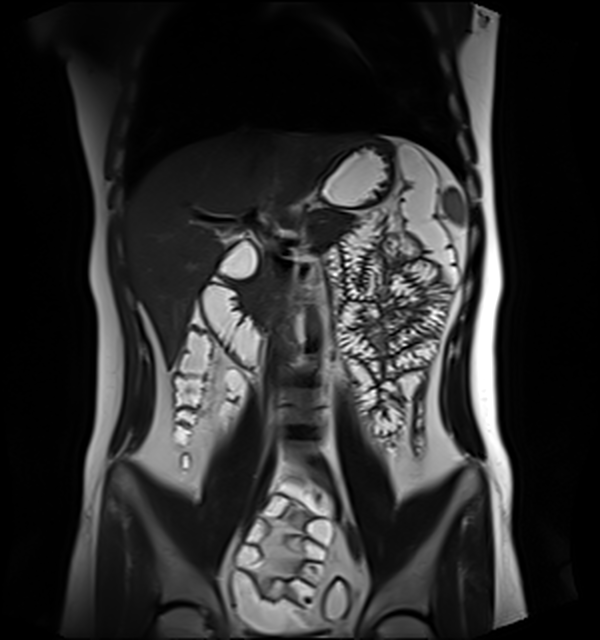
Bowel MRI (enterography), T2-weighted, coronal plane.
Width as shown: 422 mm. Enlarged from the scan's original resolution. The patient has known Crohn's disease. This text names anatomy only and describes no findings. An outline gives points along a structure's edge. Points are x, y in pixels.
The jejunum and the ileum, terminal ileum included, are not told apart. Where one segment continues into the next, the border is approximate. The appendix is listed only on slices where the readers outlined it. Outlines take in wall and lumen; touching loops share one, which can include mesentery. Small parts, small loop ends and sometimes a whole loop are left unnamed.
Seen on this image: the stomach to the left of the midline, the duodenum on both sides of the midline, the jejunum/ileum on both sides of the midline, the appendix to the right of the midline, the ascending colon to the right of the midline, the transverse colon to the left of the midline, the descending colon to the left of the midline and the sigmoid colon to the left of the midline.
The stomach lies at outline (378, 138) (389, 140) (395, 146) (395, 183) (389, 195) (371, 207) (351, 211) (322, 203) (318, 199) (320, 182) (336, 162) (352, 148).
Duodenum, 2 separate parts: outline (244, 238) (249, 238) (259, 250) (259, 269) (253, 277) (232, 281) (231, 285) (237, 290) (241, 307) (267, 332) (265, 361) (259, 373) (240, 367) (226, 355) (208, 331) (198, 307) (198, 294) (214, 273) (218, 258); outline (344, 234) (349, 234) (349, 239) (341, 248) (343, 305) (334, 317) (334, 294) (324, 279) (320, 258).
Jejunum/ileum, 3 separate parts: outline (228, 368) (237, 368) (255, 375) (243, 405) (226, 419) (220, 415) (220, 406) (226, 397) (224, 372); outline (284, 482) (319, 496) (319, 513) (327, 516) (333, 524) (333, 541) (327, 548) (325, 571) (309, 610) (309, 627) (297, 633) (260, 633) (240, 621) (234, 613) (228, 578) (234, 569) (234, 550) (242, 541) (244, 532), not counting the area inside outline (284, 516) (301, 533) (286, 533) (283, 536) (283, 545) (290, 552) (301, 554) (301, 559) (285, 564) (291, 574) (289, 577) (272, 575) (260, 581) (256, 577) (256, 572) (264, 565) (264, 552) (260, 542) (272, 529) (268, 520) (279, 520); outline (376, 208) (387, 210) (395, 218) (395, 229) (417, 244) (424, 260) (437, 266) (443, 295) (448, 302) (451, 300) (439, 336) (439, 349) (429, 366) (429, 373) (425, 374) (413, 394) (395, 453) (384, 449) (358, 415) (350, 380) (334, 341) (334, 318) (344, 305) (342, 248) (350, 239) (346, 232) (366, 212).
Appendix: outline (184, 450) (189, 452) (189, 469) (182, 477) (180, 454).
The ascending colon occupies outline (198, 308) (213, 342) (213, 359) (191, 439) (180, 447) (172, 439) (174, 410) (170, 376) (182, 355) (192, 314).
The transverse colon lies at outline (402, 146) (413, 146) (425, 156) (417, 177) (407, 183) (402, 181) (398, 169) (398, 152).
The descending colon lies in 2 separate regions: outline (426, 158) (437, 168) (441, 178) (437, 215) (449, 230) (457, 252) (459, 285) (449, 301) (444, 295) (438, 266) (426, 259) (418, 244) (404, 233) (398, 213) (400, 188) (418, 177); outline (426, 376) (429, 381) (425, 392) (425, 449) (421, 457) (416, 457) (410, 445) (414, 396).
The sigmoid colon lies at outline (334, 576) (343, 576) (347, 580) (351, 588) (351, 609) (345, 619) (326, 621) (320, 613) (320, 600).